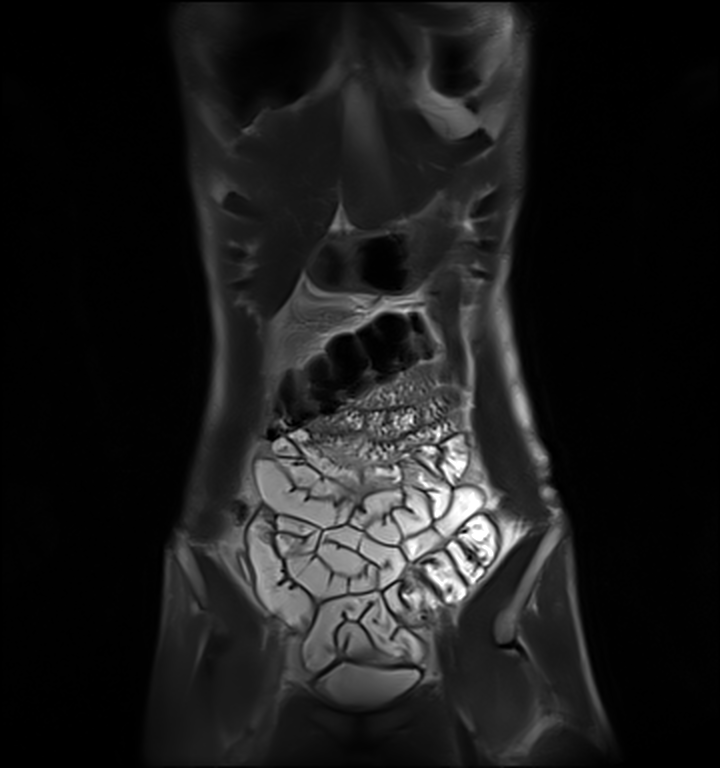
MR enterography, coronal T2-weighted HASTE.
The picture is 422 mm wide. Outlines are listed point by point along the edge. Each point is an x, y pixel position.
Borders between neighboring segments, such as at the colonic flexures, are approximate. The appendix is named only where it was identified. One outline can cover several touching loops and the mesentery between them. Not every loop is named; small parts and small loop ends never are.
Stomach: outline (392, 232) (403, 234) (405, 267) (421, 278) (411, 293) (326, 291) (312, 281) (310, 272) (324, 248) (335, 248) (349, 262) (358, 242).
The small intestine lies at outline (420, 370) (427, 372) (430, 390) (449, 386) (461, 396) (461, 429) (469, 440) (469, 467) (463, 481) (483, 490) (485, 505) (466, 517) (437, 549) (410, 563) (401, 577) (379, 592) (387, 611) (423, 638) (423, 661) (392, 659) (381, 653) (363, 661) (338, 657) (327, 669) (310, 673) (300, 659) (302, 636) (262, 607) (252, 584) (240, 571) (238, 556) (244, 549) (244, 526) (260, 501) (252, 475) (254, 460) (266, 449) (266, 438) (305, 428) (335, 414) (342, 404) (372, 386), excluding the area inside outline (340, 448) (351, 448) (363, 462) (363, 467) (340, 463) (334, 457) (334, 452) and outline (362, 486) (367, 486) (369, 489) (365, 493) (362, 493) (360, 495) (358, 492) (360, 491) (360, 488).
Transverse colon: outline (380, 312) (419, 312) (435, 342) (433, 357) (414, 363) (391, 379) (374, 383) (361, 395) (346, 399) (333, 413) (318, 415) (305, 425) (266, 437) (264, 428) (272, 413) (272, 398) (284, 374) (303, 368) (324, 353) (334, 336) (355, 332).
The descending colon is seen at outline (478, 512) (493, 514) (501, 530) (499, 555) (489, 567) (482, 565) (458, 541) (460, 524).
The sigmoid colon is seen at outline (448, 540) (457, 540) (485, 566) (485, 575) (469, 588) (463, 601) (446, 607) (429, 625) (402, 625) (388, 611) (380, 592) (401, 578) (416, 560) (443, 548).